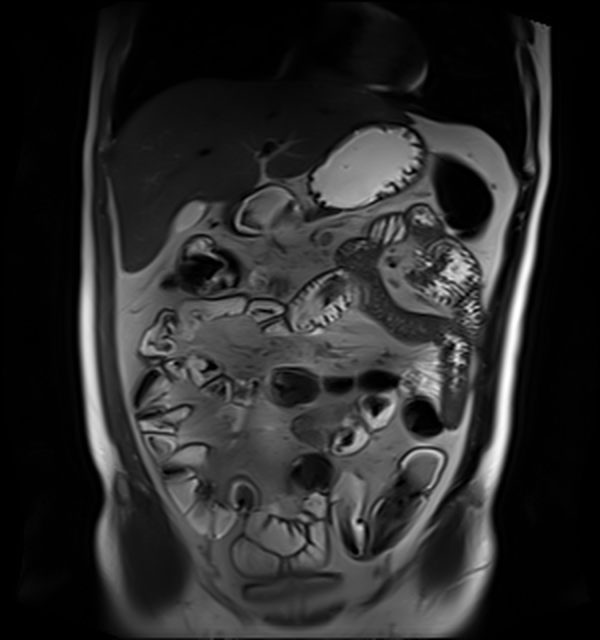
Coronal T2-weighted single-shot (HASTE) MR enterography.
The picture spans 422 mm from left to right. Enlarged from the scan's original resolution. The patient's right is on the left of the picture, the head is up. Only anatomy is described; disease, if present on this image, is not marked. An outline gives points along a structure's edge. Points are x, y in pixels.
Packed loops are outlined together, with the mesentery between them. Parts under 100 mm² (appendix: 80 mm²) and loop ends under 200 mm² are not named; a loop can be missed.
The stomach appears in 2 parts: outline 264,184 281,184 289,188 297,198 299,209 290,213 273,233 259,237 232,233 226,225 228,208; outline 372,122 407,124 421,134 427,157 419,181 405,191 363,209 339,213 320,209 308,195 308,174 340,138 350,130.
The small intestine occupies outline 412,204 427,204 439,218 443,235 450,242 467,248 481,266 481,305 485,321 471,356 469,391 461,421 455,429 444,427 444,420 429,395 414,393 401,402 399,417 396,415 387,427 372,433 369,443 353,455 332,455 326,449 325,437 319,443 310,443 294,435 292,422 302,414 309,414 324,434 335,430 340,416 360,394 397,392 404,383 404,370 431,360 436,353 436,346 431,343 414,345 400,341 357,307 344,311 335,323 317,335 290,333 272,337 262,333 247,315 232,315 206,319 187,337 177,338 175,353 178,356 205,356 213,360 226,376 255,382 253,393 257,399 247,408 245,427 241,429 232,429 230,422 222,421 218,415 218,410 233,404 233,401 191,381 178,381 173,386 173,397 182,404 193,406 191,415 179,426 179,435 188,442 205,442 211,448 209,459 199,475 213,482 218,494 224,493 234,476 249,478 259,492 259,507 263,510 266,502 277,500 279,515 284,518 291,518 298,511 308,492 323,492 327,496 329,559 323,569 305,575 284,571 267,579 242,575 232,565 230,546 242,533 244,522 240,519 221,539 196,533 172,503 158,466 142,443 132,405 136,382 144,371 136,355 138,342 162,308 179,310 182,306 193,306 198,298 243,292 252,298 289,302 308,280 336,265 334,252 344,240 361,236 368,222 376,216 403,212, not counting the area inside outline 408,240 413,246 415,263 405,272 405,281 428,304 441,308 441,313 404,309 394,301 384,285 378,271 380,254 388,246.
The transverse colon lies in 2 separate regions: outline 194,234 211,236 218,248 233,252 244,268 253,266 256,270 267,270 285,278 289,282 289,289 276,295 269,287 252,287 249,283 240,283 233,289 224,289 205,297 181,289 162,289 160,280 174,267 182,244; outline 438,154 449,154 475,172 447,227 440,221 432,187 432,170.
The descending colon lies at outline 476,174 485,182 489,192 491,211 487,225 473,239 450,237 448,224.
Sigmoid colon, 4 separate parts: outline 274,366 313,368 319,386 317,397 291,405 270,401 264,391 264,376; outline 414,446 443,448 447,452 447,465 429,497 417,510 407,533 393,547 369,561 356,561 344,551 338,530 328,523 328,496 323,491 290,491 286,483 288,466 296,456 310,452 323,454 333,464 336,474 355,472 363,478 367,486 367,514 374,500 392,487 400,456; outline 366,370 395,372 397,385 389,393 372,393 369,389 354,387 351,391 336,395 333,391 326,391 326,386 322,383 324,376 353,378 358,372; outline 414,394 427,396 439,414 441,431 431,439 418,439 402,425 402,404.